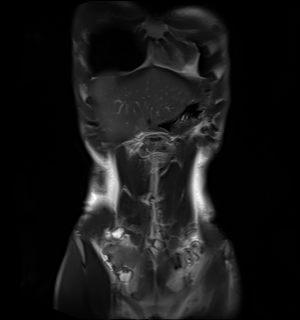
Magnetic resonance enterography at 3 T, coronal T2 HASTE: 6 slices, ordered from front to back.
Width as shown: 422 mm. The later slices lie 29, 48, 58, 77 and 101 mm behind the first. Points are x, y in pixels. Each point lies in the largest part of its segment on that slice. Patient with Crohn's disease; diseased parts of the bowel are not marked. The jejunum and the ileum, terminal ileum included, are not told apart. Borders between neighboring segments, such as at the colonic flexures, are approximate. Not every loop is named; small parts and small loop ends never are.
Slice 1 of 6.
Stomach (192, 115), small intestine (117, 234), cecum (123, 275), sigmoid colon (179, 261).
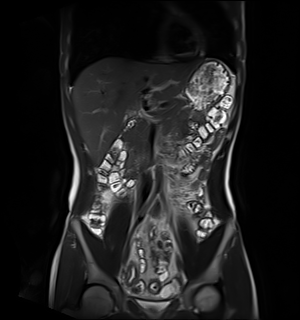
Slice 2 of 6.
Stomach (211, 80), duodenum (140, 163), small intestine (200, 193), ascending colon (96, 219), transverse colon (217, 116), sigmoid colon (171, 289).
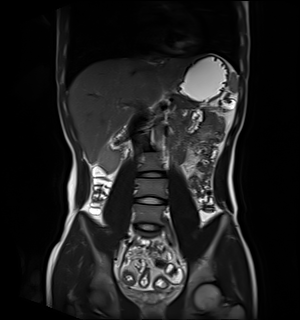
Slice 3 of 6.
Stomach (205, 79), duodenum (121, 136), small intestine (199, 112), ascending colon (102, 180), transverse colon (226, 102), sigmoid colon (175, 275).
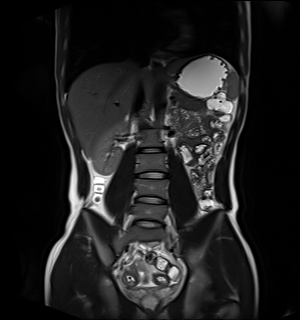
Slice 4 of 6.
Stomach (202, 78), small intestine (186, 160), ascending colon (99, 179), descending colon (222, 107), sigmoid colon (172, 272), rectum (151, 302).
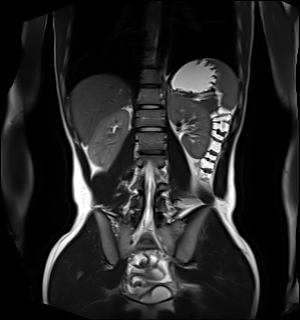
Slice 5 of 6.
Stomach (197, 76), small intestine (136, 279), descending colon (221, 118), sigmoid colon (145, 261), rectum (156, 293).
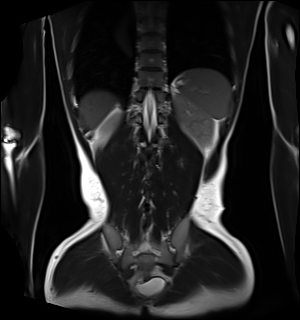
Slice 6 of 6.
Stomach (180, 81), rectum (148, 287).
In order along the tract: stomach (slices 1, 2, 3, 4, 5 and 6); duodenum (slices 2 and 3); small intestine (slices 1, 2, 3, 4 and 5); cecum (slice 1); ascending colon (slices 2, 3 and 4); transverse colon (slices 2 and 3); descending colon (slices 4 and 5); sigmoid colon (slices 1, 2, 3, 4 and 5); rectum (slices 4, 5 and 6).